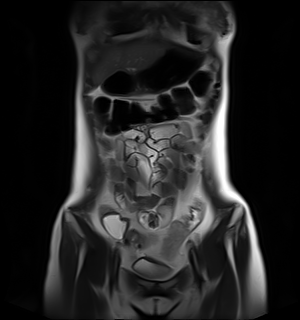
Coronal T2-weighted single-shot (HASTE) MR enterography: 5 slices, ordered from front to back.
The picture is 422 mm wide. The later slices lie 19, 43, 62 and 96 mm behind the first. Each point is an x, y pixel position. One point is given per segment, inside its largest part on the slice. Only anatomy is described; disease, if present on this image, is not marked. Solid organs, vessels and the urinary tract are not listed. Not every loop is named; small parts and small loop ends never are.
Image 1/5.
Stomach (174, 67), jejunum/ileum (146, 166), transverse colon (118, 116), descending colon (197, 210), sigmoid colon (179, 230).
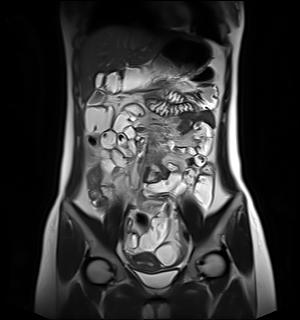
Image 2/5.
Stomach (184, 57), jejunum/ileum (206, 146), appendix (118, 201), ascending colon (93, 140), transverse colon (98, 118), descending colon (203, 189), sigmoid colon (168, 252).
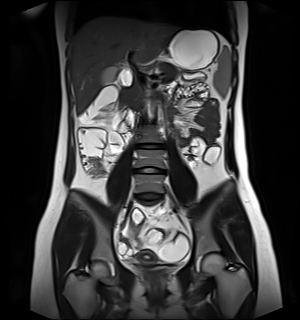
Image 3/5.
Stomach (190, 49), duodenum (130, 117), jejunum/ileum (202, 147), cecum (93, 168), ascending colon (92, 141), descending colon (211, 156), sigmoid colon (177, 249).
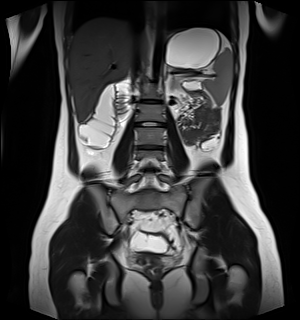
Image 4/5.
Stomach (195, 48), duodenum (123, 88), jejunum/ileum (190, 99), ascending colon (97, 132), descending colon (194, 87), sigmoid colon (141, 241), rectum (154, 271).
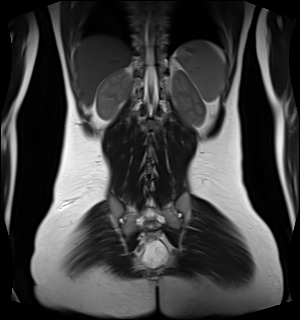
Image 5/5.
Rectum (155, 255).
Summary: stomach on images 1, 2, 3 and 4; duodenum on images 3 and 4; jejunum/ileum on images 1, 2, 3 and 4; appendix on image 2; cecum on image 3; ascending colon on images 2, 3 and 4; transverse colon on images 1 and 2; descending colon on images 1, 2, 3 and 4; sigmoid colon on images 1, 2, 3 and 4; rectum on images 4 and 5.